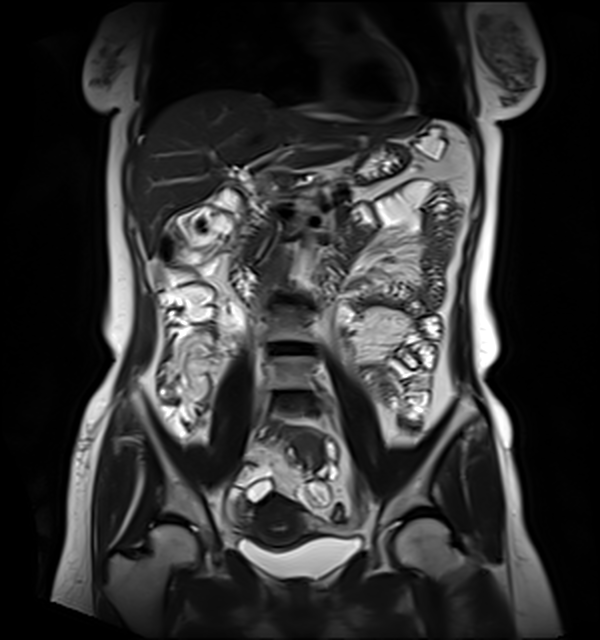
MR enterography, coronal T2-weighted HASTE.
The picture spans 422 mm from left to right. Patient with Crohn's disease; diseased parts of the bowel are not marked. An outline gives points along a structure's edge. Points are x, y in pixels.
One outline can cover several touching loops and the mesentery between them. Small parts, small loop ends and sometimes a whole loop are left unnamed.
This slice shows the stomach, the duodenum on both sides of the midline, the small intestine on both sides of the midline, the cecum to the right of the midline, the ascending colon to the right of the midline, the transverse colon to the left of the midline and the sigmoid colon to the left of the midline.
Stomach and bowel:
- Stomach: outline (266, 170) (293, 170) (298, 174) (313, 172) (315, 181) (291, 193) (282, 191) (275, 197) (266, 197) (254, 189) (256, 178); outline (374, 136) (387, 136) (390, 144) (401, 142) (409, 148) (411, 159) (407, 167) (393, 177) (358, 185) (350, 166) (368, 149) (368, 140)
- Duodenum: outline (260, 196) (269, 200) (265, 227) (257, 239) (247, 246) (245, 253) (257, 272) (259, 283) (267, 288) (267, 295) (254, 307) (249, 301) (246, 303) (240, 299) (232, 289) (228, 281) (228, 266) (238, 224) (246, 217) (244, 206) (251, 208) (250, 202); outline (362, 198) (367, 198) (373, 204) (375, 221) (379, 227) (343, 278) (343, 287) (337, 292) (335, 299) (324, 309) (310, 292) (324, 277) (326, 250) (333, 246) (337, 250) (337, 259) (340, 259) (344, 249) (344, 224) (348, 221) (348, 210)
- Small intestine: outline (230, 302) (239, 308) (241, 314) (241, 331) (237, 335) (232, 335) (224, 327) (220, 315) (220, 310); outline (244, 462) (255, 462) (262, 474) (271, 474) (275, 489) (259, 503) (251, 506) (249, 519) (230, 521) (224, 515) (222, 500) (226, 488); outline (270, 420) (319, 428) (337, 444) (339, 475) (329, 484) (331, 501) (325, 507) (306, 509) (296, 501) (294, 490) (304, 478) (286, 463) (284, 446) (279, 443) (268, 445) (256, 439) (256, 432); outline (438, 184) (447, 184) (455, 201) (463, 208) (453, 255) (445, 270) (445, 299) (437, 312) (443, 320) (443, 333) (437, 342) (429, 403) (423, 409) (406, 407) (398, 413) (388, 409) (362, 381) (360, 366) (387, 356) (402, 341) (408, 320) (399, 311) (376, 307) (369, 312) (369, 321) (353, 335) (348, 335) (336, 319) (336, 306) (342, 298) (354, 295) (348, 289) (350, 282) (369, 276) (372, 268) (381, 270) (388, 278) (415, 278) (418, 275) (418, 262) (424, 249) (424, 244) (418, 239) (418, 230)
- Cecum: outline (162, 358) (170, 364) (207, 364) (211, 368) (207, 413) (185, 437) (174, 437) (160, 413) (156, 370)
- Ascending colon: outline (204, 204) (219, 204) (235, 214) (231, 239) (219, 252) (221, 265) (209, 280) (221, 292) (221, 301) (217, 305) (223, 331) (217, 336) (215, 359) (211, 363) (170, 363) (162, 357) (162, 350) (166, 347) (162, 343) (166, 310) (160, 305) (154, 287) (154, 278) (164, 263) (158, 257) (158, 234) (172, 216) (181, 214) (186, 208)
- Transverse colon: outline (410, 178) (427, 178) (437, 184) (425, 206) (419, 229) (413, 233) (403, 229) (384, 229) (372, 200); outline (432, 124) (443, 126) (447, 138) (447, 149) (437, 161) (410, 147) (410, 142)
- Sigmoid colon: outline (336, 502) (345, 504) (345, 521) (341, 525) (334, 525) (330, 521) (330, 512); outline (406, 408) (425, 410) (423, 425) (417, 433) (408, 433) (396, 423) (396, 414)